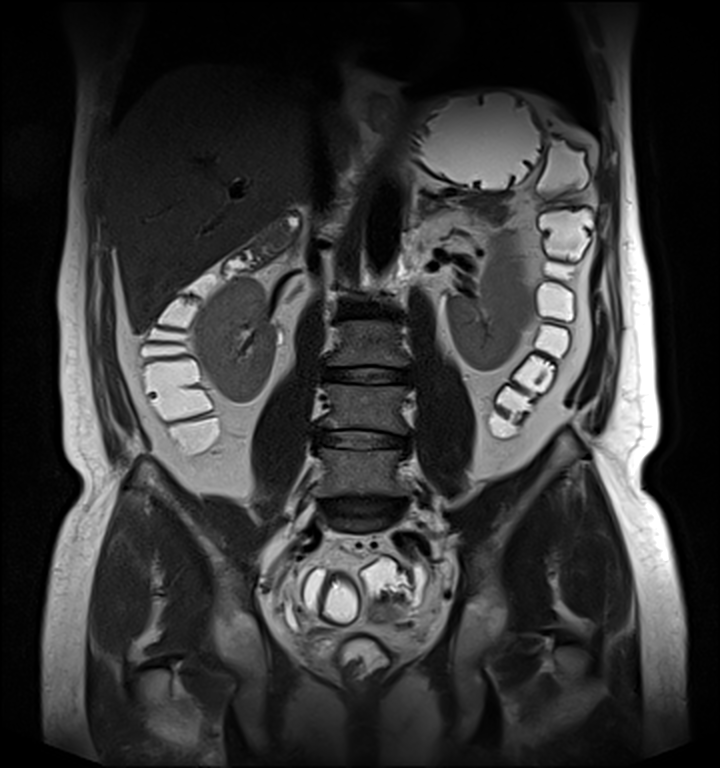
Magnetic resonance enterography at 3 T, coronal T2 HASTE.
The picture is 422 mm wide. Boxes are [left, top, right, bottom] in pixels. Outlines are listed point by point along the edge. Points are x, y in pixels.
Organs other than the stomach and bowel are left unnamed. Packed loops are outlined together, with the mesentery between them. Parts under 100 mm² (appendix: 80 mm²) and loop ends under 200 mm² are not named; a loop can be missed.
The slice passes through the stomach on the left side, the duodenum on the right side, the ascending colon on the right side, the transverse colon on both sides, the descending colon on the left side, the sigmoid colon on both sides and the rectum.
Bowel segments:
- Stomach: box [410, 90, 545, 191]
- Duodenum: outline 288,210 299,210 305,222 295,243 274,257 267,267 224,281 218,271 220,266 234,252 251,244 258,232
- Ascending colon: outline 182,292 191,292 203,300 191,322 189,343 203,372 203,387 221,422 221,433 213,447 195,459 174,443 154,417 144,403 140,385 142,360 138,357 138,344 164,306
- Transverse colon: outline 204,272 215,274 217,282 213,295 205,305 199,295 191,291 180,291 182,286; box [532, 132, 591, 201]
- Descending colon: outline 578,194 582,202 595,208 595,223 589,247 573,276 575,321 571,324 571,347 557,364 555,385 547,397 535,404 519,433 509,439 496,439 489,429 484,429 494,392 530,351 538,325 534,290 544,281 542,264 546,261 540,253 542,234 534,223 538,204
- Sigmoid colon: box [298, 552, 429, 625]
- Rectum: box [334, 632, 397, 693]